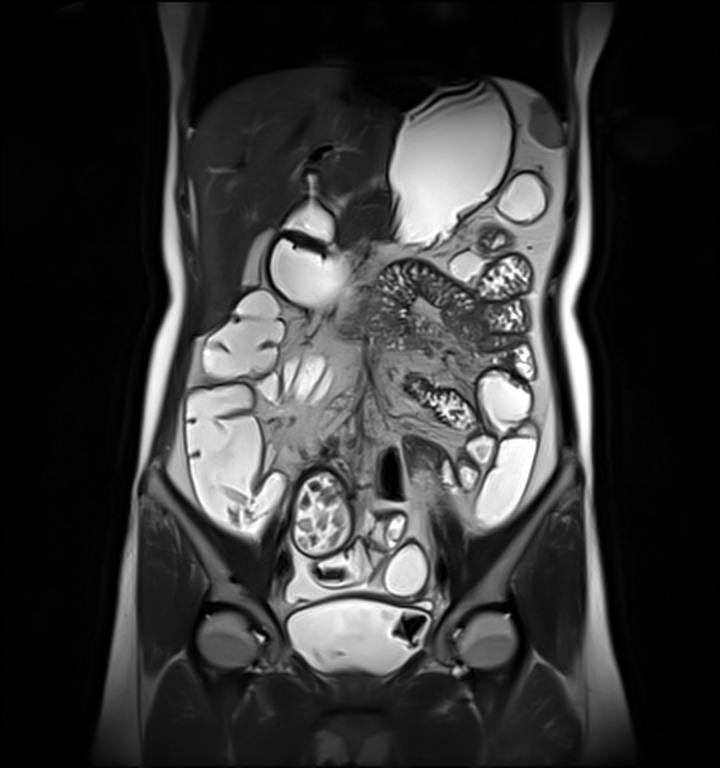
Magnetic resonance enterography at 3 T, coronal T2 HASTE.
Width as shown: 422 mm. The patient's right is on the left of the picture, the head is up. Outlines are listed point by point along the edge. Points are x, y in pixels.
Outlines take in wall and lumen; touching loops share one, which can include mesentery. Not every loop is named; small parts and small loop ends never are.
This slice shows the stomach on both sides of the midline, the duodenum, the jejunum/ileum on both sides of the midline, the cecum to the right of the midline, the ascending colon to the right of the midline, the transverse colon on both sides of the midline, the descending colon to the left of the midline and the sigmoid colon.
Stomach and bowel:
- Stomach: outline 280,232 301,234 324,246 335,244 342,250 351,250 353,299 319,311 304,311 274,293 264,275 264,256 272,238; outline 476,80 489,80 499,86 517,124 513,163 503,185 433,251 395,261 378,259 378,246 392,239 386,162 402,116 444,90
- Duodenum: outline 306,196 319,198 333,210 337,218 337,235 333,243 324,245 301,233 280,231 284,214; outline 362,298 367,300 365,331 346,333 344,316 348,312 355,312
- Jejunum/ileum: outline 268,442 275,446 275,459 269,471 260,477 256,468 262,461 264,446; outline 316,466 335,470 347,484 355,514 351,518 354,534 360,531 362,514 368,508 376,514 395,508 409,518 397,547 367,583 322,587 312,577 312,560 292,547 288,502 302,474; outline 488,226 509,232 513,238 509,249 527,256 535,272 533,287 525,296 531,314 527,337 537,362 537,377 529,384 533,411 505,443 495,446 493,459 483,468 473,489 448,493 437,481 420,485 410,479 402,438 411,434 431,440 455,458 468,432 440,423 431,409 404,393 402,380 408,372 417,372 436,386 459,390 471,402 474,382 490,362 487,357 468,351 451,335 431,349 412,347 398,351 372,343 372,284 386,264 423,258 469,288 504,247 482,239 482,230, minus the area inside outline 418,300 423,300 428,306 431,306 435,310 435,317 418,313 414,309 414,304
- Cecum: outline 188,466 222,484 249,484 259,476 260,486 268,474 283,468 289,474 287,491 279,511 265,524 265,535 259,541 234,537 221,523 208,517 192,493
- Ascending colon: outline 206,380 245,380 255,390 255,415 265,445 255,468 257,477 249,483 222,483 197,467 186,467 182,406 188,390
- Transverse colon: outline 256,286 271,290 283,308 287,333 279,350 279,365 308,348 325,356 331,385 319,401 272,405 245,379 208,381 202,373 198,356 206,334 219,328 230,317 240,296; outline 488,224 503,229 488,225 481,230 481,239 486,244 503,247 479,279 466,287 446,273 446,264 458,250 475,242 480,230; outline 518,170 539,172 551,188 547,211 541,219 529,225 510,223 494,209 496,196
- Descending colon: outline 526,422 537,422 541,430 535,461 498,457 498,446 505,444
- Sigmoid colon: outline 394,444 397,444 403,460 401,469 407,495 399,501 384,503 378,497 374,460; outline 410,538 421,540 429,556 427,585 413,597 386,595 380,589 382,570 390,554; outline 494,454 508,460 527,460 533,473 517,509 499,525 486,529 476,523 472,504